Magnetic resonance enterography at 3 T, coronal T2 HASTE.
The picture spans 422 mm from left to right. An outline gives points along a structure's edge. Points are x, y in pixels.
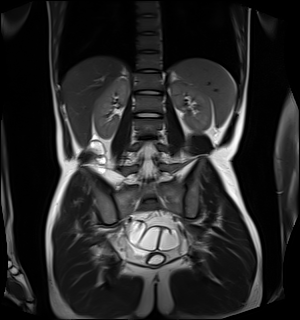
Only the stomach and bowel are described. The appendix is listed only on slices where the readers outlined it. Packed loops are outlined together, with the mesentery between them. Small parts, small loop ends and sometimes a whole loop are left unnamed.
This slice shows the ascending colon on the right side, the sigmoid colon on both sides and the rectum.
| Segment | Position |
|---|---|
| ascending colon | outline 93,134 95,134 98,137 105,148 106,162 102,165 97,161 97,155 89,149 89,144 |
| sigmoid colon | outline 135,220 146,223 147,229 153,226 167,226 170,229 176,230 180,239 179,245 167,251 153,251 142,249 132,244 125,235 126,229 |
| rectum | outline 151,252 162,253 166,258 164,262 156,266 147,264 145,261 147,255 |